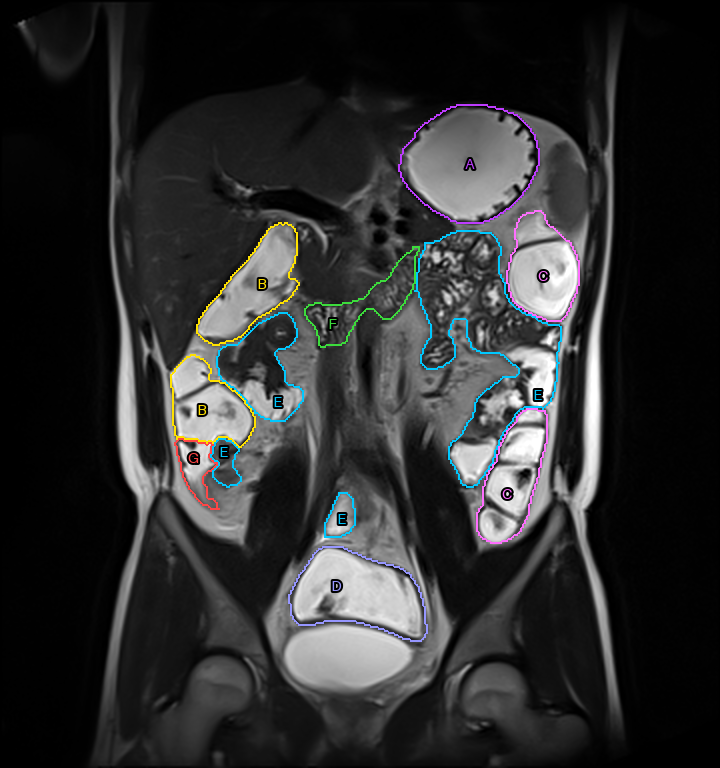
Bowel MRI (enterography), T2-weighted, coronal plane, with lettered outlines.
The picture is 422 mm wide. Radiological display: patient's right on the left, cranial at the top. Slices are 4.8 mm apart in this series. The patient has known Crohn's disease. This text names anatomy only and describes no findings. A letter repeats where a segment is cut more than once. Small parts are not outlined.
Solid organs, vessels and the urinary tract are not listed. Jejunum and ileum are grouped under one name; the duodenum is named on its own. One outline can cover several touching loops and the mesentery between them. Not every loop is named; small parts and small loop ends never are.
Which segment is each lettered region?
A: stomach
B: ascending colon
C: descending colon
D: sigmoid colon
E: small intestine
F: duodenum
G: cecum